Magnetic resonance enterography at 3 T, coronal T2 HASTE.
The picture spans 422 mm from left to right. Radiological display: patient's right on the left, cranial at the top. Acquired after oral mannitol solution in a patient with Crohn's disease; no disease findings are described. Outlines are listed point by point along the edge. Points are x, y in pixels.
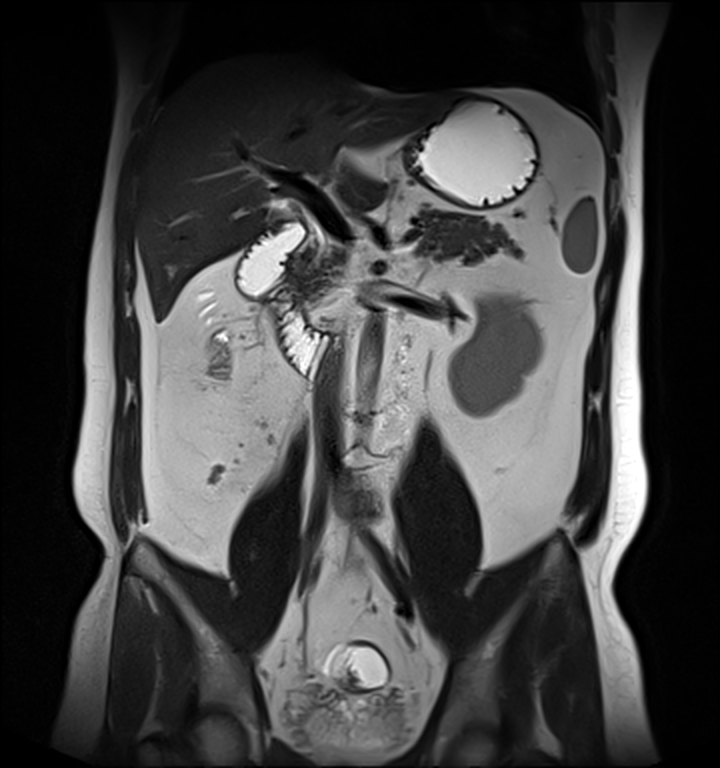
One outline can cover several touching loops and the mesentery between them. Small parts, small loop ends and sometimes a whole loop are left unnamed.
{"stomach": "outline (470, 94) (505, 102) (529, 124) (539, 142) (541, 163) (535, 179) (519, 197) (501, 207) (472, 209) (450, 203) (416, 181) (402, 161) (402, 146) (410, 138)", "duodenum": "outline (290, 218) (303, 220) (309, 237) (289, 256) (285, 283) (316, 328) (343, 336) (343, 349) (323, 362) (317, 381) (304, 379) (288, 365) (278, 351) (274, 324) (266, 308) (259, 301) (242, 297) (234, 285) (234, 266) (248, 246) (264, 230)", "cecum": "outline (216, 330) (225, 330) (231, 336) (229, 359) (233, 371) (227, 381) (216, 381) (210, 375) (210, 336)", "ascending colon": "outline (208, 286) (219, 290) (221, 301) (217, 304) (217, 323) (204, 331) (192, 311) (192, 296) (196, 290)", "sigmoid colon": "outline (350, 640) (369, 640) (387, 656) (393, 675) (379, 691) (354, 695) (320, 673) (318, 662) (326, 650)"}